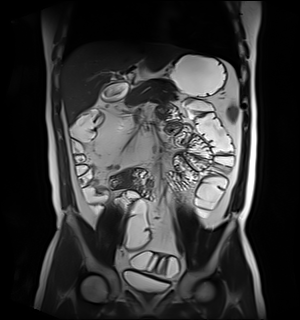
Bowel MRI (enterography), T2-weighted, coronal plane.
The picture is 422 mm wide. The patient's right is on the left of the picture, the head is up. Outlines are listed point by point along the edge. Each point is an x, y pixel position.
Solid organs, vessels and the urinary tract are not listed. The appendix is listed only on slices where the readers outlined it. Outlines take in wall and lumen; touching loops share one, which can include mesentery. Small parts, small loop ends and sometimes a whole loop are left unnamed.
This slice shows the stomach on the patient's left, the duodenum on both sides of the midline, the jejunum/ileum on both sides of the midline, the cecum on the patient's right, the ascending colon on the patient's right, the transverse colon on both sides of the midline, the descending colon on the patient's left and the sigmoid colon on both sides of the midline.
Stomach: outline (186, 53) (211, 56) (221, 61) (227, 71) (227, 79) (223, 88) (212, 95) (200, 98) (190, 97) (179, 92) (168, 76) (168, 69) (177, 58).
The duodenum lies in 2 separate regions: outline (120, 80) (127, 81) (130, 85) (130, 89) (127, 95) (121, 100) (115, 102) (103, 101) (100, 97) (102, 89) (106, 85); outline (167, 102) (172, 104) (169, 109) (169, 119) (161, 120) (156, 116) (154, 109) (158, 104).
The jejunum/ileum lies in 2 separate regions: outline (84, 163) (94, 165) (92, 170) (92, 184) (95, 188) (102, 184) (108, 186) (109, 177) (125, 168) (144, 168) (152, 176) (152, 187) (157, 195) (157, 199) (155, 201) (150, 201) (140, 197) (134, 200) (126, 210) (124, 210) (112, 202) (113, 198) (117, 196) (121, 190) (112, 190) (110, 197) (107, 197) (105, 202) (101, 206) (102, 208) (99, 211) (96, 211) (85, 201) (82, 195) (82, 189) (77, 181) (77, 175) (74, 170) (73, 164); outline (173, 104) (177, 106) (183, 116) (183, 120) (189, 123) (194, 128) (195, 132) (208, 144) (212, 153) (213, 167) (213, 172) (204, 176) (193, 187) (179, 195) (169, 190) (165, 178) (166, 172) (174, 169) (172, 158) (174, 154) (180, 149) (174, 144) (173, 138) (164, 131) (165, 121) (170, 119) (170, 109).
The cecum occupies outline (84, 154) (86, 156) (86, 158) (81, 163) (77, 162) (71, 157) (71, 156).
The ascending colon lies at outline (78, 118) (92, 128) (94, 128) (96, 132) (92, 140) (89, 142) (80, 143) (82, 146) (83, 154) (72, 155) (68, 147) (67, 134) (69, 133) (68, 130) (70, 125) (74, 123).
The transverse colon appears in 2 parts: outline (93, 108) (99, 110) (103, 114) (103, 121) (96, 128) (92, 127) (82, 119) (80, 119) (81, 115); outline (187, 97) (194, 99) (204, 99) (212, 103) (214, 106) (214, 110) (203, 111) (197, 114) (193, 119) (190, 119) (187, 116) (185, 110) (181, 106) (182, 100).
Descending colon: outline (209, 111) (215, 112) (222, 125) (231, 137) (234, 146) (235, 162) (231, 171) (225, 175) (228, 179) (228, 184) (224, 194) (222, 197) (219, 198) (218, 204) (210, 210) (206, 217) (201, 218) (194, 211) (193, 198) (195, 196) (195, 189) (198, 183) (204, 177) (214, 172) (213, 153) (209, 144) (196, 130) (193, 120) (197, 115).
Sigmoid colon, 2 separate parts: outline (140, 198) (144, 199) (147, 204) (147, 219) (151, 231) (151, 239) (141, 249) (129, 252) (124, 247) (126, 239) (125, 223) (129, 216) (129, 211) (132, 204); outline (145, 250) (176, 256) (180, 262) (180, 271) (175, 276) (168, 278) (162, 274) (139, 270) (132, 267) (129, 263) (130, 257).